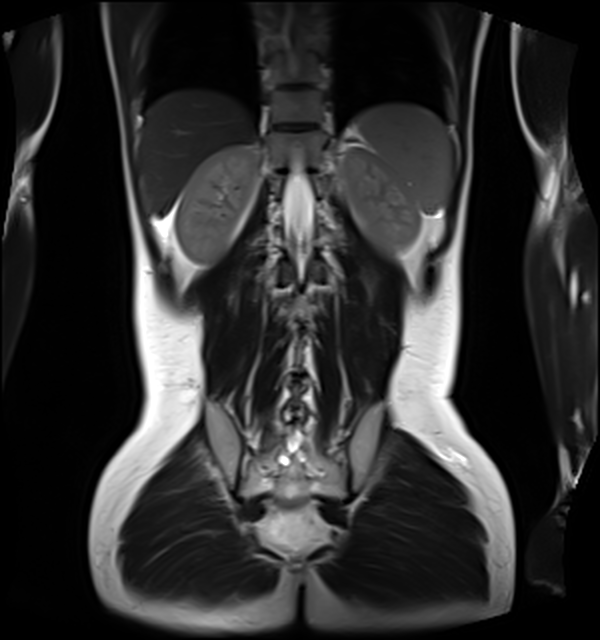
Bowel MRI (enterography), T2-weighted, coronal plane.
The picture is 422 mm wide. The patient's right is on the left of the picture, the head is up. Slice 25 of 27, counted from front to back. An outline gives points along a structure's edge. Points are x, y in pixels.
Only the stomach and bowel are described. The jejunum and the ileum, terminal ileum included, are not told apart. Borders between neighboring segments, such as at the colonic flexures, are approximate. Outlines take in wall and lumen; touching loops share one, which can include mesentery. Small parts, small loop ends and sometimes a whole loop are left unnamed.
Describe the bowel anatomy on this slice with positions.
Rectum: outline 288,504 303,506 319,534 319,539 303,553 282,551 270,543 266,535 270,516 278,508.